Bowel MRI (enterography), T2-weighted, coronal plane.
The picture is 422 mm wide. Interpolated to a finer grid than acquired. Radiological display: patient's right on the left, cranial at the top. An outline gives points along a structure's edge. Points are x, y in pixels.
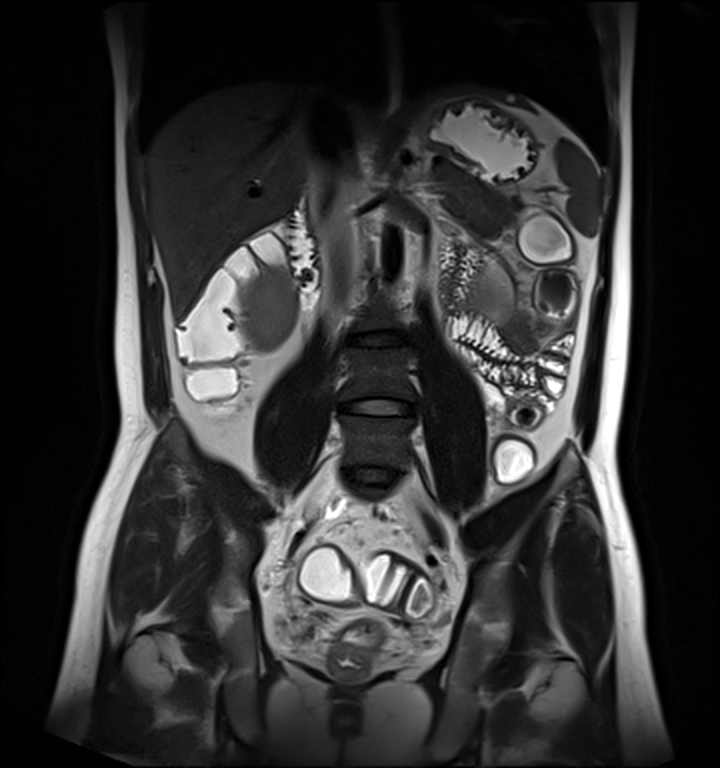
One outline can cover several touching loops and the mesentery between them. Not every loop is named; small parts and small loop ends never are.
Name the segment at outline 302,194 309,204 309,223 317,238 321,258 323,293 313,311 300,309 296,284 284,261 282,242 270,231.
Duodenum.
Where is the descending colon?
Outline 502,434 531,442 537,456 535,467 513,485 500,485 492,475 490,452 494,440; outline 524,400 543,412 541,423 531,431 512,427 506,421 508,412; outline 534,210 555,212 577,244 577,255 569,269 577,278 579,309 571,325 542,319 532,305 532,284 542,268 520,255 516,230.
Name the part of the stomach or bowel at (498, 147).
Stomach.
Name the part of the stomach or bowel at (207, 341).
Ascending colon.
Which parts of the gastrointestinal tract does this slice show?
The slice passes through the stomach on the patient's left, the duodenum on the patient's right, the small intestine, the ascending colon on the patient's right, the descending colon on the patient's left, the sigmoid colon on both sides of the midline and the rectum.